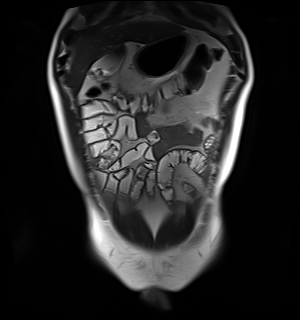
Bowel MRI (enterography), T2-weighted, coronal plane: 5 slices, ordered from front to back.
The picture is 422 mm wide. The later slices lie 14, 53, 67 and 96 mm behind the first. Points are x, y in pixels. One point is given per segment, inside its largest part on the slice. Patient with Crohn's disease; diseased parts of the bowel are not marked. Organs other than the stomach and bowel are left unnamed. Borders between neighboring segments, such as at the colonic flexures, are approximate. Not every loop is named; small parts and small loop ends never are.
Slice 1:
Stomach (159, 59), small intestine (92, 138), ascending colon (95, 91), transverse colon (193, 76).
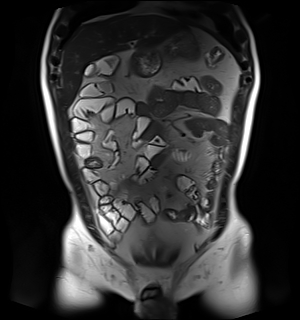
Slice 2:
Stomach (147, 63), small intestine (105, 223), ascending colon (100, 88), transverse colon (106, 66).
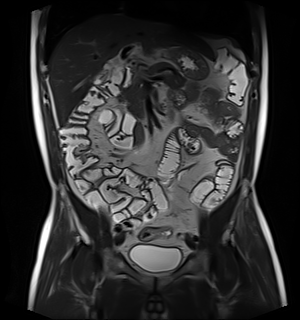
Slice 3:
Stomach (193, 65), duodenum (176, 95), small intestine (95, 204), cecum (75, 166), ascending colon (74, 136), transverse colon (223, 53), descending colon (236, 70), sigmoid colon (148, 233).
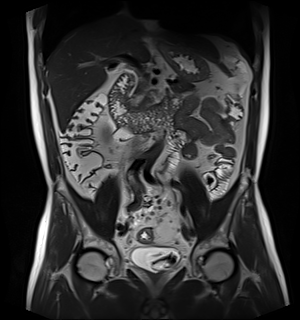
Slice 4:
Stomach (190, 67), duodenum (141, 123), small intestine (175, 161), cecum (82, 167), ascending colon (76, 140), descending colon (235, 110), sigmoid colon (145, 236).
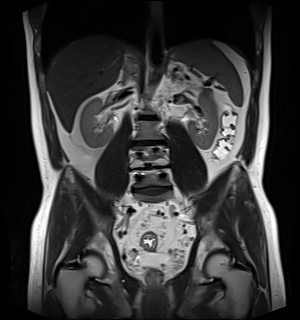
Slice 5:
Descending colon (229, 118), sigmoid colon (149, 241), rectum (153, 278).
Summary: stomach (slices 1, 2, 3 and 4); duodenum (slices 3 and 4); small intestine (slices 1, 2, 3 and 4); cecum (slices 3 and 4); ascending colon (slices 1, 2, 3 and 4); transverse colon (slices 1, 2 and 3); descending colon (slices 3, 4 and 5); sigmoid colon (slices 3, 4 and 5); rectum (slice 5).